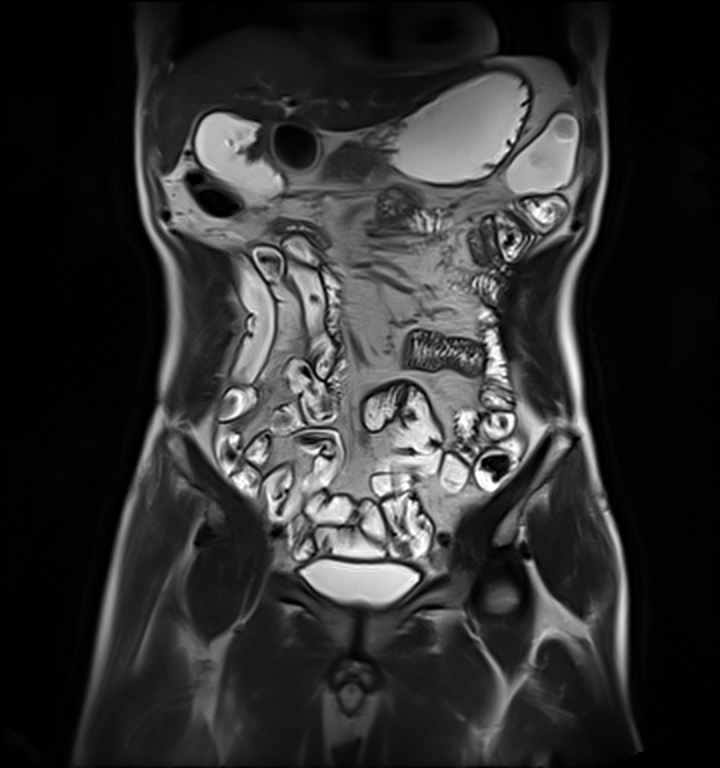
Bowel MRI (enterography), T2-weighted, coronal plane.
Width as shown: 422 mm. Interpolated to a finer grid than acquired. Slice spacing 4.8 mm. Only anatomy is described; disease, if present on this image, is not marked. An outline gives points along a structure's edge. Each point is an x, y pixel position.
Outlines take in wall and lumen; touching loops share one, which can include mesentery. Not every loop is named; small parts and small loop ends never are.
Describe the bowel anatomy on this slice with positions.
The stomach lies in 2 separate regions: outline 210,110 237,110 267,126 269,149 287,178 281,197 258,199 244,195 194,159 192,132 198,118; outline 496,64 507,64 523,72 531,82 533,101 513,151 491,177 477,185 432,187 406,179 386,163 380,138 396,120 442,88.
The duodenum lies at outline 274,122 299,122 309,126 321,140 319,157 305,169 278,163 270,149 268,131.
Small intestine, 3 separate parts: outline 276,218 313,224 327,238 321,259 341,278 341,329 347,371 333,425 343,438 345,457 329,491 345,492 354,498 373,498 372,492 375,494 389,520 391,541 387,553 393,559 318,555 303,563 294,561 286,545 286,530 281,523 268,519 264,500 240,493 214,459 212,424 220,396 228,387 228,370 246,315 234,291 238,273 236,252 254,242 273,242 268,226, not counting the area inside outline 296,338 303,340 303,355 290,355 281,368 281,377 291,399 276,405 267,425 249,439 244,439 242,430 246,418 260,403 258,382 278,340 289,342 and outline 276,436 291,438 297,449 311,458 311,465 299,483 291,461 268,467; outline 392,184 415,190 422,208 443,210 451,218 449,227 427,237 382,229 376,219 376,202 382,190; outline 554,194 565,196 569,211 555,231 515,264 499,304 499,327 509,354 517,425 499,443 488,445 477,456 469,470 469,481 461,491 448,493 434,475 440,469 442,446 447,448 454,441 456,410 478,407 480,382 453,369 428,373 402,367 404,338 414,328 475,338 480,300 470,291 468,282 478,266 468,253 468,230 477,226 482,216 516,198 547,198.
The transverse colon appears in 2 parts: outline 194,160 241,192 247,209 229,219 204,215 182,183 184,172 194,165; outline 558,108 573,110 581,120 581,145 573,183 549,195 510,193 500,181 500,170.
The descending colon lies at outline 514,426 523,426 529,432 527,455 521,461 514,461 500,447 500,440.
The sigmoid colon appears in 2 parts: outline 384,380 413,380 433,402 433,413 445,436 437,473 422,475 415,482 421,509 435,524 429,551 421,559 394,559 388,553 392,541 390,520 368,487 368,478 394,449 394,426 381,433 368,433 371,443 367,447 362,447 358,439 366,431 358,419 358,406; outline 490,446 499,446 504,454 519,463 503,476 501,485 493,493 482,495 472,485 472,468 478,456.